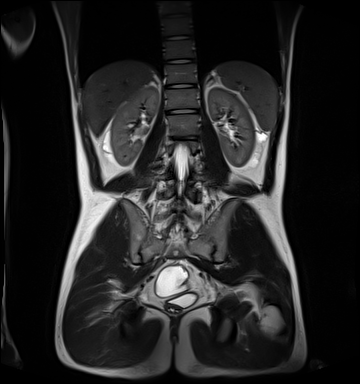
Bowel MRI (enterography), T2-weighted, coronal plane.
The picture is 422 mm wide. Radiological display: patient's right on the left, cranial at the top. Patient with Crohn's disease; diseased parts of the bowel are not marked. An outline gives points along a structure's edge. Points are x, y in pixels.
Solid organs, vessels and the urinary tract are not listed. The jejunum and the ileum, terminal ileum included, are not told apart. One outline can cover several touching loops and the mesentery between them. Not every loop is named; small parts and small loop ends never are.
This slice shows the ascending colon on the right side, the sigmoid colon and the rectum.
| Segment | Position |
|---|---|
| ascending colon | outline (106, 132) (109, 132) (109, 142) (113, 157) (112, 162) (108, 161) (102, 150) (102, 141) |
| sigmoid colon | outline (169, 264) (181, 264) (185, 267) (179, 267) (176, 269) (162, 268) (160, 270) (163, 267) |
| rectum | outline (179, 268) (185, 268) (188, 271) (187, 283) (189, 290) (195, 292) (198, 298) (191, 306) (177, 313) (171, 313) (164, 307) (165, 301) (168, 298) (160, 298) (154, 293) (154, 282) (162, 269) (176, 270) |